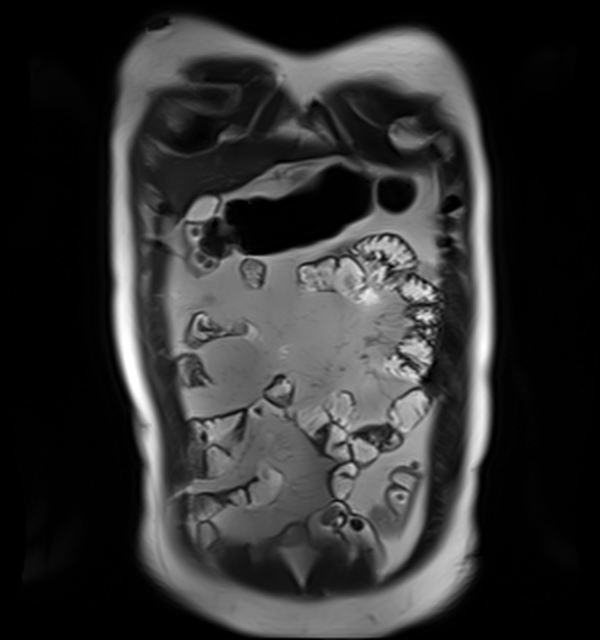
Bowel MRI (enterography), T2-weighted, coronal plane.
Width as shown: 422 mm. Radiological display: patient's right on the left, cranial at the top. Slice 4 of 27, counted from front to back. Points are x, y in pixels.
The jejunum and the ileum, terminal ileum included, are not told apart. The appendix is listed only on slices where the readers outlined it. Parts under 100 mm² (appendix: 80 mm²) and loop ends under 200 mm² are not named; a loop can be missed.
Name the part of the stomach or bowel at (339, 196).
Transverse colon.
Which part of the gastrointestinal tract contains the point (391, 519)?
Sigmoid colon.
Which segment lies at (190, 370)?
Small intestine.
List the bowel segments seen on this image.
Seen on this image: the small intestine on both sides, the transverse colon on both sides and the sigmoid colon on the left side.